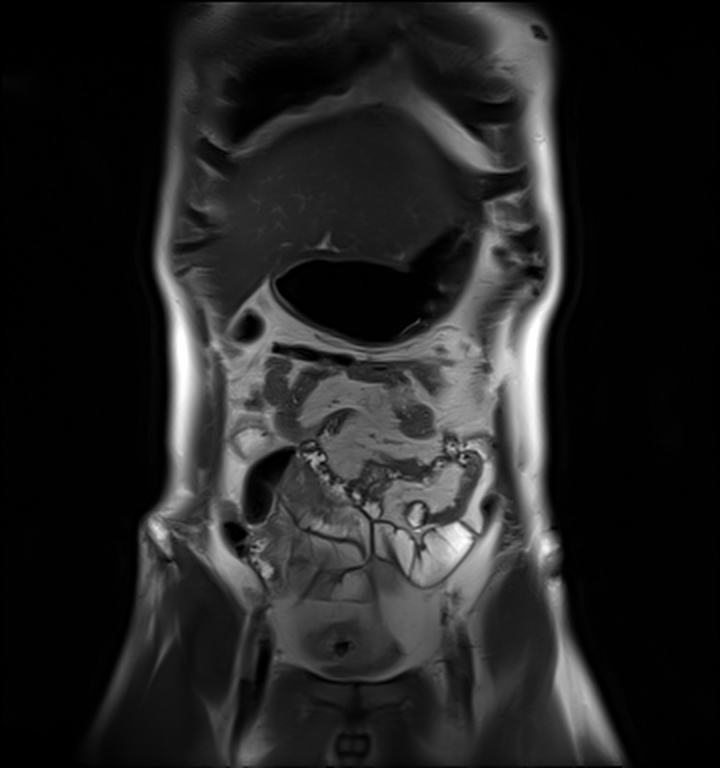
Coronal T2-weighted single-shot (HASTE) MR enterography.
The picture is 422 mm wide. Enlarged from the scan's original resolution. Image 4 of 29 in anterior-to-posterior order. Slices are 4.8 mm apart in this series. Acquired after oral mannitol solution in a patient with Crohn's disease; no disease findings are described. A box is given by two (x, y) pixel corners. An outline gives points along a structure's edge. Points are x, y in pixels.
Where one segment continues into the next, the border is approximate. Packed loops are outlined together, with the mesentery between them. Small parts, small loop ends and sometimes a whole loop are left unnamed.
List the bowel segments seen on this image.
The slice passes through the stomach on both sides of the midline, the small intestine (jejunum and ileum) on both sides of the midline, the cecum to the right of the midline, the transverse colon on both sides of the midline and the descending colon to the left of the midline.
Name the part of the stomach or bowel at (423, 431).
Small intestine (jejunum and ileum).
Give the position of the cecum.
Box (218, 502)-(247, 553).
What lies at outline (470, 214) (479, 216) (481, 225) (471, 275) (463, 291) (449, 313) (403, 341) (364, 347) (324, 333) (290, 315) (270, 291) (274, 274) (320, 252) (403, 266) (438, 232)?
Stomach.
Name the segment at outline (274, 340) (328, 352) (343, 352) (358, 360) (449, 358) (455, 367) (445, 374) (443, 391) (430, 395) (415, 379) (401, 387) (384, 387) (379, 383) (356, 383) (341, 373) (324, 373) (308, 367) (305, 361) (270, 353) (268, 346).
Transverse colon.